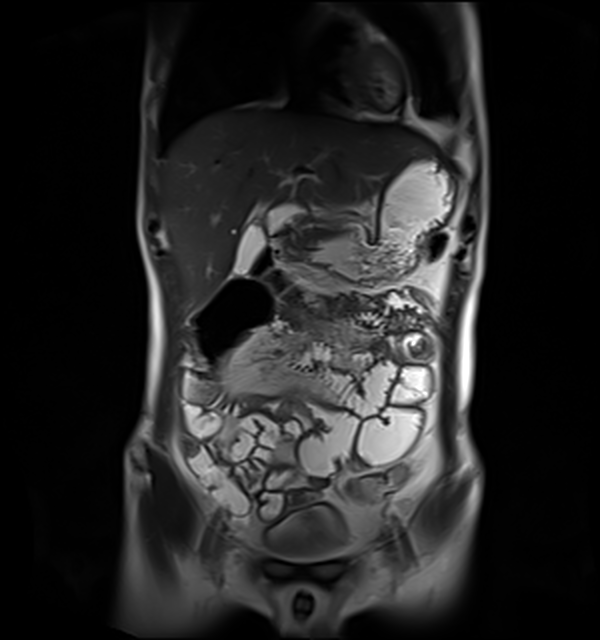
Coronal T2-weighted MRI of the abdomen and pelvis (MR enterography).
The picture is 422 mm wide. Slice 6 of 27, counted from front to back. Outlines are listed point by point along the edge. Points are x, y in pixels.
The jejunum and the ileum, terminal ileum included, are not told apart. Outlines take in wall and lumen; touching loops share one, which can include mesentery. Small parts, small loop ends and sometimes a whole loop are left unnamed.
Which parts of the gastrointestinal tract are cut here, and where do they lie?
Stomach: outline 416,156 437,156 449,164 457,180 457,201 447,225 425,238 425,249 419,256 419,263 407,279 378,281 373,287 364,287 323,267 290,259 284,253 282,236 288,231 288,226 306,216 318,220 359,218 371,228 373,240 376,237 376,208 384,184, excluding the area inside outline 306,230 335,230 337,233 331,241 300,241 298,236.
The duodenum is seen at outline 276,198 305,200 311,213 288,225 283,235 268,237 262,231 262,214 266,206.
The jejunum/ileum lies at outline 236,276 251,276 265,282 280,304 307,312 320,320 360,310 381,312 384,316 391,316 394,310 411,310 417,314 429,328 427,333 433,344 433,355 429,360 433,391 423,402 427,423 415,451 404,457 401,463 383,469 374,467 365,473 352,473 342,467 315,501 290,509 275,523 262,521 256,515 255,505 249,512 247,523 232,519 210,497 182,457 180,442 188,436 182,429 178,388 182,368 192,357 182,343 182,330 188,327 190,316 205,308 216,292, excluding the area inside outline 262,324 267,324 276,338 305,336 297,347 286,349 281,355 288,368 321,382 325,388 321,399 307,387 297,385 292,385 277,395 246,391 230,399 224,393 222,378 214,368 227,368 230,356, outline 346,356 349,356 349,359 361,368 359,375 354,375 349,369 342,369 334,365 336,358 345,358, outline 228,416 235,420 235,433 233,439 224,445 218,439 218,434 222,431 224,420, outline 288,442 293,442 293,459 291,461 278,461 276,450 and outline 300,474 305,478 305,483 303,485 294,485 294,482 298,479.
Transverse colon: outline 264,244 273,252 273,265 281,268 296,286 308,292 335,296 338,292 383,294 390,288 419,288 433,298 431,319 435,322 435,331 411,309 394,309 391,315 360,309 320,319 307,311 280,303 261,277 232,277 248,273 254,254.
The descending colon lies at outline 436,232 447,234 449,241 445,244 443,253 438,255 433,263 428,263 426,261 428,257 426,238.
The sigmoid colon occupies outline 402,462 407,466 407,479 393,493 388,493 373,503 356,501 342,493 344,484 350,478 372,472 385,472 388,466.